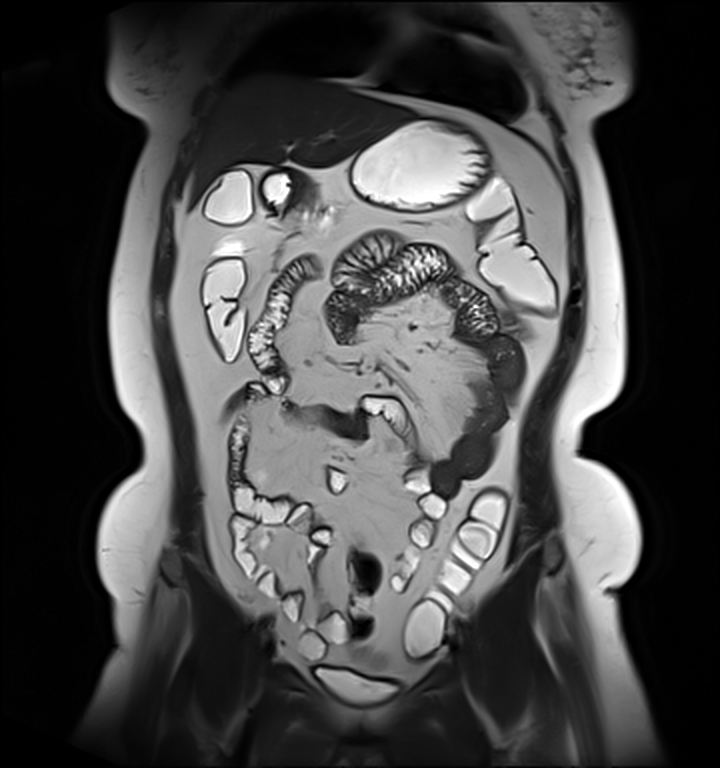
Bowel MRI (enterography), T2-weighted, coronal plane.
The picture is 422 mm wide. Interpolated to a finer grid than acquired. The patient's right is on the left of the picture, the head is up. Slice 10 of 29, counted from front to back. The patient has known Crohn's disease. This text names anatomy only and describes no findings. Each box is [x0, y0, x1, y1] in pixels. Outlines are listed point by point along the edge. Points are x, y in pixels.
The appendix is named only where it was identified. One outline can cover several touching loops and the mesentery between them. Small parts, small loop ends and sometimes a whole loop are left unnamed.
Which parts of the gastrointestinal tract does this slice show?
The slice passes through the stomach on both sides of the midline, the small intestine on both sides of the midline, the transverse colon on both sides of the midline, the descending colon on the patient's left and the sigmoid colon.
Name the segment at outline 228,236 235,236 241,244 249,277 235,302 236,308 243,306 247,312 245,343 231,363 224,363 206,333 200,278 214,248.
Transverse colon.
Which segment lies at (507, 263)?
Descending colon.
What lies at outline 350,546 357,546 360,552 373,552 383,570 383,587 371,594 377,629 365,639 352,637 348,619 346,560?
Sigmoid colon.
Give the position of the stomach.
Box [258, 166, 317, 217]; box [346, 116, 493, 213].
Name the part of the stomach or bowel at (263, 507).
Small intestine.